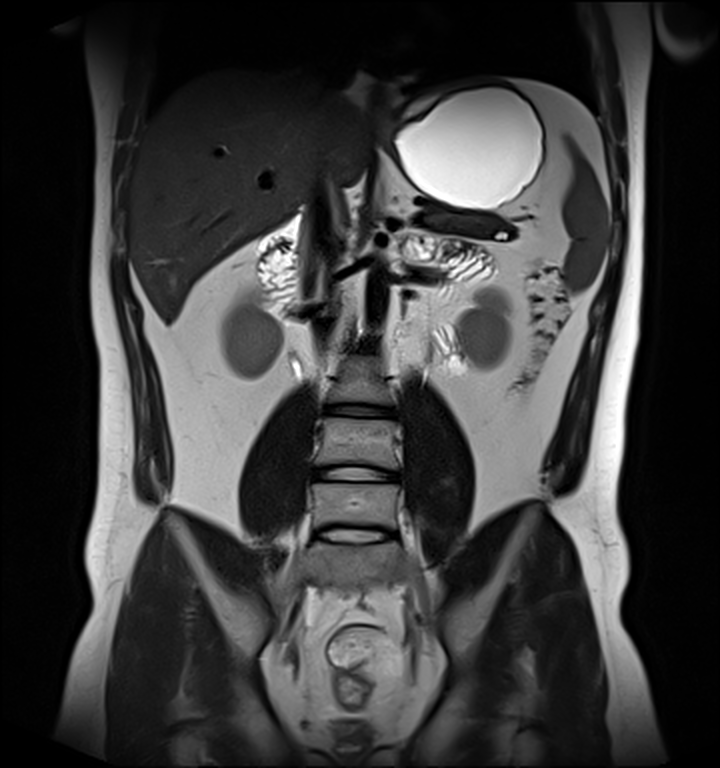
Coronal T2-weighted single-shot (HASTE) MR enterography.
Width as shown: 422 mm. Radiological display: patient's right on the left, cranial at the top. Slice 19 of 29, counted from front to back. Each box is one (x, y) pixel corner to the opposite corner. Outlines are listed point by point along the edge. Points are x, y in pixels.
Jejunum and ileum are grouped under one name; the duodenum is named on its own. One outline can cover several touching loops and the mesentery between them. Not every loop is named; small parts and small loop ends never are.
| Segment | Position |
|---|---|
| stomach | box (390, 80) to (545, 211) |
| duodenum | outline 296,210 305,212 305,219 299,224 297,248 301,301 283,315 292,324 303,322 307,329 286,329 268,313 252,267 258,242 281,226; box (398, 230) to (439, 261) |
| small intestine | outline 440,318 447,318 455,328 459,355 471,364 469,377 458,379 453,373 446,375 442,350 432,337 432,330; box (436, 238) to (497, 287) |
| descending colon | outline 536,258 542,262 555,258 559,262 557,267 567,288 565,297 571,304 571,317 547,356 533,389 525,395 508,395 506,388 520,377 530,353 530,310 522,286 524,278 536,269 |
| sigmoid colon | box (324, 622) to (403, 681) |
| rectum | box (328, 670) to (375, 713); box (328, 718) to (375, 761) |